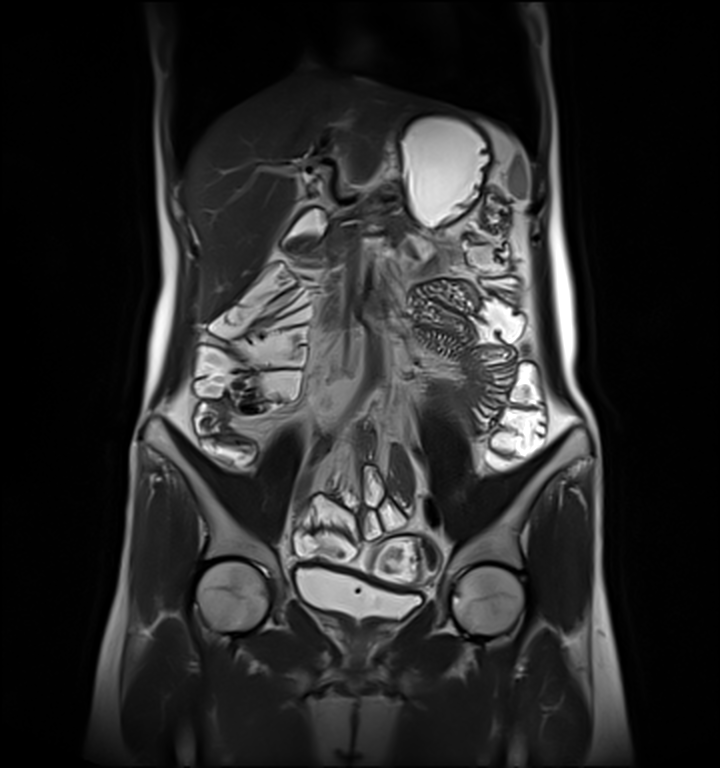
Magnetic resonance enterography at 3 T, coronal T2 HASTE.
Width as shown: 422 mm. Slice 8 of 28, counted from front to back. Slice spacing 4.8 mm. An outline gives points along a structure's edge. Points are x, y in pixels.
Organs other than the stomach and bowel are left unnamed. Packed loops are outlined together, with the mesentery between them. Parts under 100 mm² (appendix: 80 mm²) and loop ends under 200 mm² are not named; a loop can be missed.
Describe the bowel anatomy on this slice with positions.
The stomach appears in 3 parts: outline 282,236 284,240 289,240 290,238 317,240 317,245 309,252 309,255 290,257 283,251 280,251 278,247 278,242; outline 432,112 457,114 475,122 491,140 493,163 481,197 467,215 447,227 422,231 406,211 396,142 412,118; outline 402,234 415,234 437,248 431,259 415,272 415,277 396,269 396,244 402,239.
Duodenum: outline 308,204 319,204 329,212 331,223 327,233 319,239 284,239 284,232 294,214.
Jejunum/ileum, 3 separate parts: outline 198,402 205,402 226,426 257,442 259,455 249,471 238,471 224,465 200,447 202,440 192,431 192,416; outline 364,418 375,428 375,461 384,474 390,469 390,448 397,444 405,450 415,476 415,511 401,531 384,535 363,552 363,569 321,559 298,559 292,553 290,536 294,516 308,498 316,492 331,492 334,476 339,476 339,481 356,494 360,491 356,426; outline 434,276 471,280 481,292 479,307 471,316 481,336 479,341 525,342 531,348 527,359 537,366 537,375 527,367 519,370 495,427 483,435 474,433 470,410 460,395 462,372 416,339 414,324 404,313 406,290.
Cecum: outline 204,398 225,400 231,412 231,421 226,425 224,420 218,415 218,412 206,405 205,401 202,401.
The ascending colon lies at outline 202,328 211,328 227,338 239,352 235,361 247,366 247,375 231,384 227,399 198,399 190,389 194,348.
The transverse colon lies in 2 separate regions: outline 274,260 283,260 292,272 319,290 317,313 309,330 303,383 291,405 269,413 236,417 228,398 232,384 248,375 248,366 236,361 240,352 227,337 200,321 198,308 210,296 235,304 264,266; outline 488,186 497,188 511,204 507,241 515,273 523,284 519,309 527,316 527,327 517,343 480,341 482,336 472,321 482,292 474,272 464,263 458,238 464,226 476,217.
The descending colon lies at outline 522,368 537,376 547,406 545,443 535,455 509,469 490,469 484,461 484,444 498,425 498,416.
The sigmoid colon lies at outline 402,532 425,534 441,550 441,569 429,583 394,585 366,569 370,548 382,538.